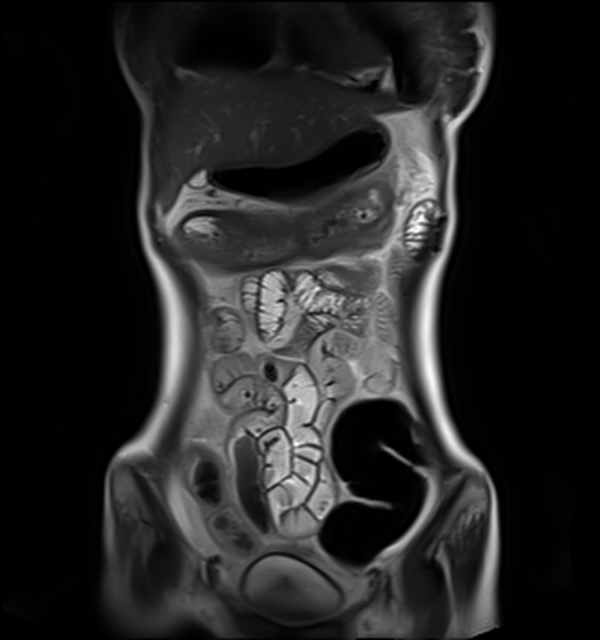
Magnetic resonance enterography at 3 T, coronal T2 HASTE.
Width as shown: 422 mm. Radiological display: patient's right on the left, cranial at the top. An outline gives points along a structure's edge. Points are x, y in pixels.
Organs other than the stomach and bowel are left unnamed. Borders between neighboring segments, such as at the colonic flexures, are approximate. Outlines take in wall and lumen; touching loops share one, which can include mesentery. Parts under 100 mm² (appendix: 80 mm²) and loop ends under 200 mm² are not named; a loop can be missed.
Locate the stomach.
Outline (370, 120) (383, 124) (391, 138) (383, 163) (367, 175) (346, 181) (309, 203) (286, 205) (250, 199) (222, 191) (208, 181) (208, 170) (214, 166) (295, 164) (321, 152).
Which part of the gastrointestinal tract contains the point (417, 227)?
Jejunum/ileum.
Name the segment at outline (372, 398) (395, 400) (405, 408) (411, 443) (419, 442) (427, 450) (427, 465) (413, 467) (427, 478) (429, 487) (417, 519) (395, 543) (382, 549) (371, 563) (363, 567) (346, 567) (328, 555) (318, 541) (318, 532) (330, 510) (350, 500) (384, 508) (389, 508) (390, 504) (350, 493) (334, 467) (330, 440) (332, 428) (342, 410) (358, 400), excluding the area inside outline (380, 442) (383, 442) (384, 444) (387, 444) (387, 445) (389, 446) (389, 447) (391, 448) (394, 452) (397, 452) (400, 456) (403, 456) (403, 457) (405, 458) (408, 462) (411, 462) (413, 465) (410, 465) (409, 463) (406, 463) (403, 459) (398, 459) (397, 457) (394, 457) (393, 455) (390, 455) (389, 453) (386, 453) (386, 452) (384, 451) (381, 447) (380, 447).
Sigmoid colon.
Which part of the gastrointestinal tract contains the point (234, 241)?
Transverse colon.
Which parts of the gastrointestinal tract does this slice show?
The slice passes through the stomach on both sides, the jejunum/ileum on both sides, the cecum on the right side, the transverse colon on both sides and the sigmoid colon.